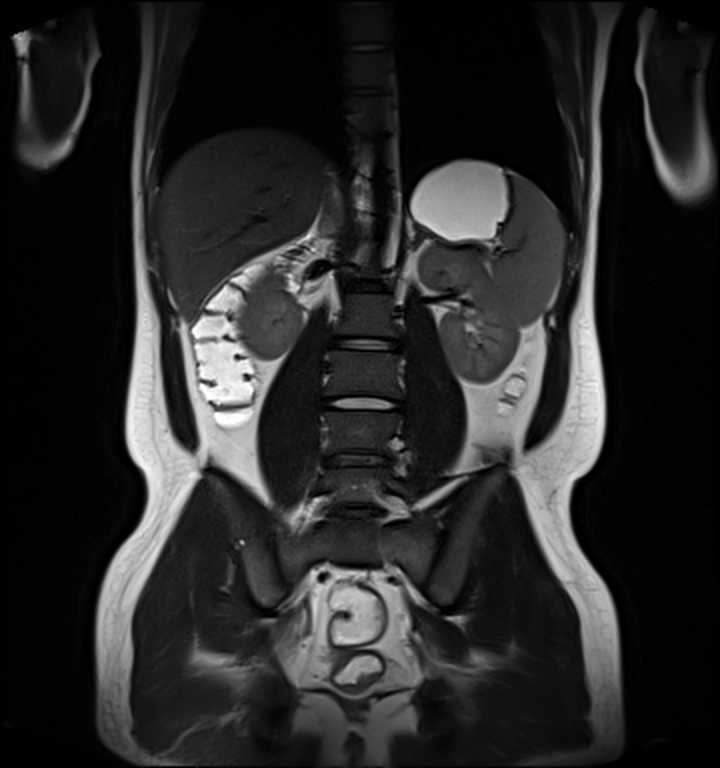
Magnetic resonance enterography at 3 T, coronal T2 HASTE.
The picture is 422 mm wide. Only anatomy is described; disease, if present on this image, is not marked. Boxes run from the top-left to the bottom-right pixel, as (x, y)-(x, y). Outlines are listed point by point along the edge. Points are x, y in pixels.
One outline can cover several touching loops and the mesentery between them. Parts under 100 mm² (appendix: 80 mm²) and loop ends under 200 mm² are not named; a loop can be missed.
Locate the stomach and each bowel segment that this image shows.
This slice shows the stomach to the left of the midline, the duodenum to the right of the midline, the ascending colon to the right of the midline, the descending colon to the left of the midline, the sigmoid colon and the rectum.
The stomach lies at box (406, 158)-(511, 243).
The duodenum lies at outline (306, 232) (319, 244) (319, 255) (301, 272) (299, 291) (290, 293) (272, 260) (286, 244).
Ascending colon: box (188, 262)-(261, 429).
The descending colon occupies outline (524, 360) (529, 362) (525, 391) (513, 413) (500, 417) (496, 413) (496, 392).
The sigmoid colon is seen at box (328, 580)-(381, 611).
The rectum occupies box (326, 598)-(387, 693).